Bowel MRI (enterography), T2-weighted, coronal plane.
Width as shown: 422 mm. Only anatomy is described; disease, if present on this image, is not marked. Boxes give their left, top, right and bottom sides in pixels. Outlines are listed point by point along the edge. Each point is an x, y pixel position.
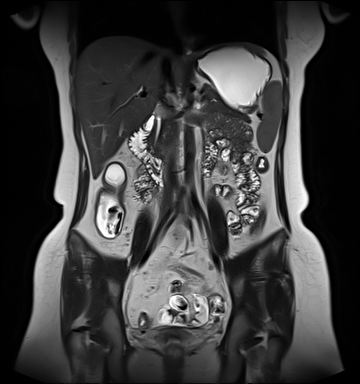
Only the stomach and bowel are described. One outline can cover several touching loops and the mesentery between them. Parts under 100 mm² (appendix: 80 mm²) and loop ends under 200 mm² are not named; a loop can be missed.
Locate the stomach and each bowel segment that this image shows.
The stomach occupies box left=196, top=44, right=271, bottom=113.
The duodenum occupies outline (152, 112) (154, 113) (154, 123) (147, 138) (147, 150) (163, 161) (163, 187) (154, 182) (146, 171) (144, 164) (130, 151) (127, 143) (127, 138) (146, 120).
The small intestine appears in 3 parts: outline (140, 164) (143, 164) (147, 174) (158, 186) (157, 192) (148, 203) (144, 203) (133, 198) (136, 194) (134, 180) (138, 176) (136, 170); box left=156, top=280, right=224, bottom=328; outline (215, 112) (237, 118) (250, 126) (253, 129) (251, 143) (257, 150) (250, 167) (256, 171) (260, 177) (260, 186) (255, 192) (260, 195) (256, 203) (260, 208) (260, 212) (253, 220) (253, 224) (249, 227) (248, 231) (236, 239) (233, 239) (229, 235) (230, 233) (226, 222) (226, 213) (229, 210) (235, 212) (239, 216) (241, 214) (235, 205) (233, 195) (231, 193) (226, 198) (220, 198) (219, 195) (215, 195) (210, 190) (216, 184) (227, 184) (231, 187) (235, 185) (231, 164) (221, 160) (219, 150) (217, 163) (210, 176) (206, 177) (202, 173) (201, 164) (205, 155) (203, 147) (206, 142) (200, 120).
The ascending colon lies at box left=94, top=187, right=125, bottom=239.
The transverse colon lies at box left=102, top=161, right=127, bottom=192.
The descending colon lies in 2 separate regions: outline (262, 210) (265, 211) (265, 218) (263, 227) (258, 231) (254, 227) (254, 222) (260, 215); box left=256, top=156, right=268, bottom=173.
The sigmoid colon lies in 2 separate regions: box left=138, top=311, right=152, bottom=333; outline (179, 264) (184, 265) (186, 267) (196, 271) (202, 275) (204, 278) (185, 279) (178, 272) (170, 268) (172, 265).
Rectum: box left=165, top=344, right=183, bottom=355.